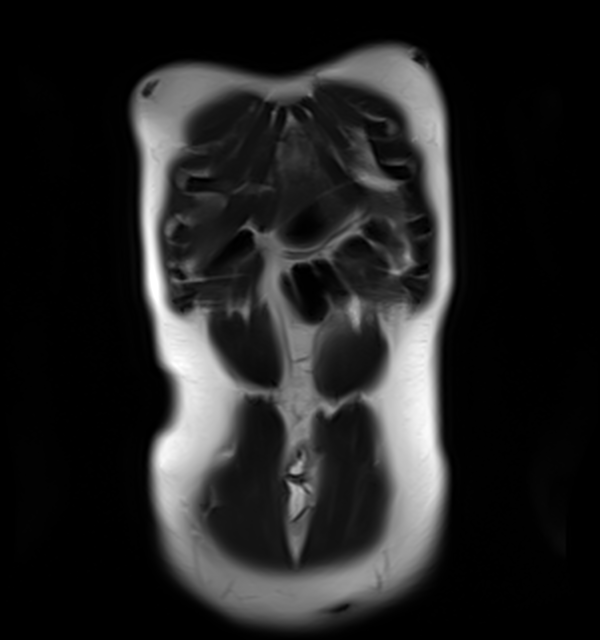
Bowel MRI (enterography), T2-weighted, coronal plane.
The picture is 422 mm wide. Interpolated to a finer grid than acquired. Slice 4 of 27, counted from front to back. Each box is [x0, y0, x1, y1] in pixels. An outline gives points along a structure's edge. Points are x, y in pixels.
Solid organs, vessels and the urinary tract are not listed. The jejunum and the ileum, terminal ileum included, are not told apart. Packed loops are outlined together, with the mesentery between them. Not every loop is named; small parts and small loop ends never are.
The slice passes through the stomach, the jejunum/ileum and the transverse colon on both sides of the midline.
The stomach occupies box [278, 200, 353, 247].
The jejunum/ileum lies at box [284, 448, 309, 519].
The transverse colon appears in 2 parts: box [216, 228, 263, 273]; outline 370,218 387,222 401,240 403,251 397,257 389,256 389,269 381,279 359,293 352,293 343,305 330,305 319,323 300,321 280,287 282,274 298,262 316,258 331,260 340,242 352,234 359,234 360,226.